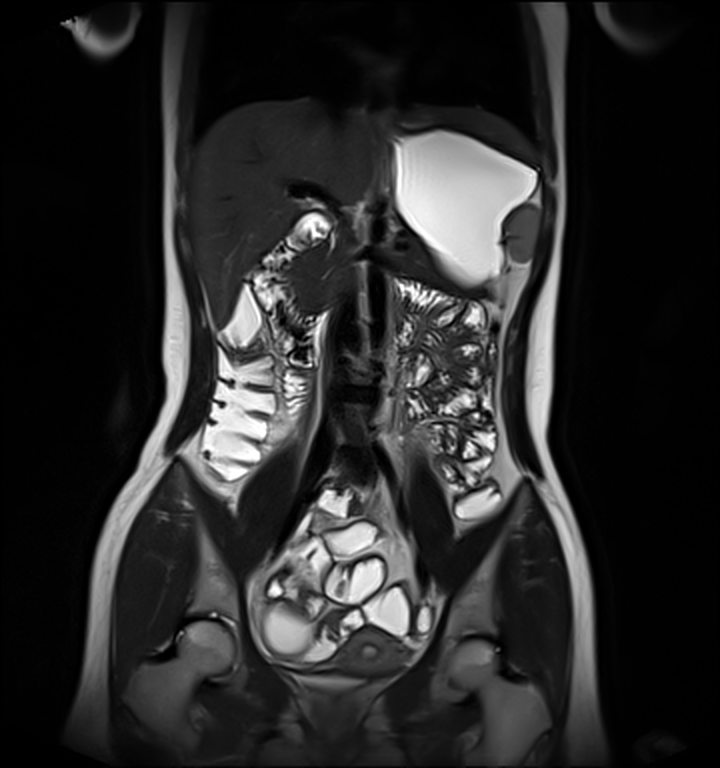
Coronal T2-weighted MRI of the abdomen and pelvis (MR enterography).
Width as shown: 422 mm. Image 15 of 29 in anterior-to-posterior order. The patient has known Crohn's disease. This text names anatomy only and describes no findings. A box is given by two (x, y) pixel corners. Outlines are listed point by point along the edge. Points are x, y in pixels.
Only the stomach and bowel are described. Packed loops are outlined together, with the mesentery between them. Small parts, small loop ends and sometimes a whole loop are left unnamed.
Seen on this image: the stomach on the patient's left, the duodenum on both sides of the midline, the small intestine on both sides of the midline, the ascending colon on the patient's right, the transverse colon on both sides of the midline and the sigmoid colon.
The stomach lies at box (388, 126)-(543, 293).
The duodenum appears in 2 parts: outline (312, 208) (333, 220) (331, 233) (317, 249) (286, 263) (283, 272) (283, 281) (297, 290) (293, 307) (298, 312) (313, 316) (333, 308) (317, 371) (310, 373) (288, 363) (270, 339) (268, 314) (256, 301) (250, 272) (260, 265) (260, 256) (288, 233) (296, 218); box (386, 274)-(437, 313).
Small intestine, 5 separate parts: box (274, 358)-(309, 423); outline (324, 488) (355, 488) (355, 499) (349, 508) (347, 521) (334, 519) (325, 511) (316, 511) (309, 520) (309, 527) (314, 532) (345, 526) (354, 518) (373, 518) (383, 528) (383, 537) (355, 555) (336, 557) (335, 567) (321, 579) (316, 579) (306, 562) (298, 559) (296, 544) (302, 538) (292, 537) (292, 532) (304, 517) (304, 510) (316, 501) (316, 494); outline (354, 608) (361, 608) (365, 625) (348, 637) (335, 655) (319, 661) (304, 661) (302, 650) (316, 639) (324, 624) (335, 630) (338, 614); box (394, 314)-(419, 349); outline (436, 292) (463, 298) (464, 306) (470, 298) (475, 298) (487, 312) (489, 335) (483, 352) (485, 357) (477, 360) (477, 367) (483, 372) (484, 380) (488, 376) (493, 378) (497, 449) (493, 465) (477, 478) (477, 487) (471, 489) (460, 489) (434, 473) (434, 456) (438, 450) (430, 443) (424, 426) (428, 422) (443, 422) (452, 416) (436, 415) (432, 411) (421, 421) (408, 421) (402, 417) (406, 386) (396, 367) (396, 356) (400, 352) (409, 352) (412, 362) (416, 354) (427, 354) (433, 358) (438, 370) (449, 372) (452, 382) (458, 386) (464, 383) (460, 374) (466, 366) (456, 361) (452, 346) (458, 342) (473, 342) (476, 333) (473, 329) (468, 327) (457, 335) (444, 333) (441, 345) (422, 349) (422, 336) (432, 329) (432, 320) (444, 307) (443, 303) (438, 303) (431, 311) (422, 311).
The ascending colon occupies box (196, 326)-(277, 483).
The transverse colon lies in 2 separate regions: outline (242, 280) (251, 284) (255, 301) (263, 310) (263, 323) (259, 337) (245, 345) (236, 345) (226, 341) (226, 336) (220, 333) (220, 326) (228, 319); outline (490, 320) (497, 320) (499, 324) (493, 348) (493, 369) (488, 369) (486, 363) (486, 350) (490, 347).
The sigmoid colon appears in 2 parts: outline (370, 554) (387, 560) (384, 590) (402, 578) (409, 582) (413, 623) (407, 637) (394, 637) (368, 625) (359, 605) (348, 607) (322, 595) (322, 580) (336, 562) (351, 564); box (450, 478)-(503, 521).